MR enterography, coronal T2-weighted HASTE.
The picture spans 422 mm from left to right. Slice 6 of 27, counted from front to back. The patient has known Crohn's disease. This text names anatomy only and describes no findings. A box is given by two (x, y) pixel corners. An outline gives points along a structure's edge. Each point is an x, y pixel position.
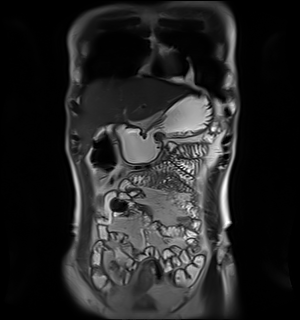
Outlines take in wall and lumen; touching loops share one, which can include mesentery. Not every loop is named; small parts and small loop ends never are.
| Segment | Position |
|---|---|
| stomach | outline (196, 92) (206, 95) (213, 106) (213, 120) (207, 128) (192, 136) (171, 138) (163, 137) (162, 148) (159, 154) (155, 159) (148, 163) (131, 164) (122, 158) (119, 142) (112, 131) (112, 128) (115, 124) (127, 123) (141, 128) (144, 132) (153, 124) (162, 120) (166, 109) (176, 100) |
| small intestine (jejunum and ileum) | outline (182, 143) (202, 143) (208, 146) (208, 152) (202, 158) (199, 169) (195, 175) (195, 178) (202, 183) (202, 189) (196, 191) (200, 196) (198, 207) (201, 209) (201, 226) (199, 233) (203, 237) (203, 243) (200, 246) (200, 250) (193, 255) (188, 263) (177, 266) (168, 273) (164, 273) (163, 281) (161, 283) (155, 283) (153, 280) (151, 287) (139, 296) (133, 293) (135, 287) (134, 285) (138, 280) (139, 272) (142, 269) (144, 263) (151, 260) (152, 257) (149, 257) (138, 264) (137, 268) (132, 272) (128, 283) (121, 285) (114, 284) (107, 293) (96, 289) (89, 276) (91, 250) (94, 243) (99, 239) (96, 222) (94, 219) (94, 213) (99, 210) (94, 206) (96, 194) (99, 193) (103, 195) (112, 189) (116, 189) (119, 182) (125, 178) (129, 172) (157, 162) (163, 154) (172, 151), excluding the area inside outline (140, 187) (149, 187) (164, 191) (167, 193) (173, 192) (187, 194) (189, 197) (188, 199) (185, 199) (178, 203) (179, 206) (186, 212) (187, 215) (177, 215) (176, 220) (179, 223) (171, 225) (166, 225) (160, 220) (154, 219) (152, 211) (148, 205) (134, 200) (134, 199) (142, 199) (146, 196), outline (135, 215) (141, 218) (143, 226) (138, 230) (140, 236) (144, 241) (144, 245) (140, 247) (135, 247) (126, 233) (108, 229) (114, 218) (127, 218), outline (151, 233) (158, 234) (163, 242) (166, 244) (170, 241) (169, 239) (181, 237) (186, 246) (182, 248) (176, 244) (171, 244) (169, 246) (165, 247) (160, 252) (154, 245) (148, 241) (148, 237), outline (110, 241) (114, 241) (115, 242) (116, 242) (118, 244) (118, 245) (116, 246) (114, 248) (112, 248) (106, 243) (107, 242) (109, 242) and outline (104, 253) (110, 255) (113, 258) (113, 259) (111, 259) (107, 263) (106, 269) (103, 263) (104, 259) (102, 257) |
| transverse colon | box (89, 130)-(117, 188); outline (128, 166) (142, 166) (142, 167) (128, 168) (126, 173) (122, 177) (120, 177) (117, 180) (116, 180) (118, 172) (123, 168); outline (170, 140) (174, 141) (179, 144) (177, 145) (172, 150) (163, 153) (157, 161) (153, 163) (150, 163) (150, 162) (155, 160) (158, 157) (161, 150) (166, 146) (167, 141); outline (213, 121) (219, 122) (221, 126) (221, 131) (215, 137) (212, 143) (207, 144) (202, 142) (193, 142) (198, 142) (201, 139) (203, 132) (208, 128) |
| sigmoid colon | outline (204, 250) (207, 252) (205, 263) (196, 281) (190, 287) (175, 286) (169, 281) (169, 278) (176, 269) (183, 268) (192, 260) (194, 256) |